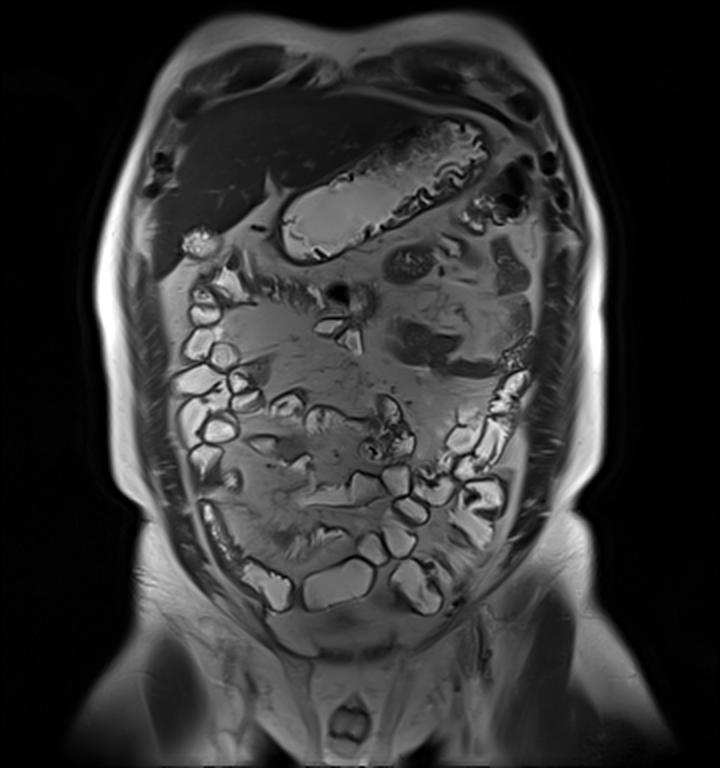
Magnetic resonance enterography at 3 T, coronal T2 HASTE.
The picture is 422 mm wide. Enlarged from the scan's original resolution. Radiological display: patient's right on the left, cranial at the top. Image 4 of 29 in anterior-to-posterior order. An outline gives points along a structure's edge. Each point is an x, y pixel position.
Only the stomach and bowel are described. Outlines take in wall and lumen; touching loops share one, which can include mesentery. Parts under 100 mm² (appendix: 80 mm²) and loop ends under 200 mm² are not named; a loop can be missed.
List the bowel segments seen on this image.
The slice passes through the stomach on both sides of the midline, the small intestine (jejunum and ileum) on both sides of the midline, the transverse colon on both sides of the midline and the sigmoid colon.
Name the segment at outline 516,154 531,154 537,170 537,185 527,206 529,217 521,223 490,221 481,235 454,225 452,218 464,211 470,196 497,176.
Transverse colon.
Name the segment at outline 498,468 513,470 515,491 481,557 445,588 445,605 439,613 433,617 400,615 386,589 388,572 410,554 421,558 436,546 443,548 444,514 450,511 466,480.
Sigmoid colon.
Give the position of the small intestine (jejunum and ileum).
Outline 498,236 509,236 515,259 527,264 535,274 533,287 525,295 537,320 537,341 531,360 535,389 515,416 513,433 503,444 497,461 487,471 468,477 445,507 431,508 429,519 417,528 415,551 398,555 393,563 382,567 375,587 365,599 358,601 356,597 326,607 329,611 321,617 310,617 299,607 276,615 261,597 232,583 218,567 196,529 192,502 202,498 215,500 229,533 247,555 301,586 308,572 321,572 341,562 354,553 354,546 350,543 325,551 318,549 294,559 288,555 286,544 272,533 272,526 309,528 325,522 347,528 351,532 349,541 353,542 360,534 380,527 394,498 372,499 363,507 325,503 300,507 288,497 304,483 300,472 293,465 280,465 271,455 256,451 242,441 241,435 221,448 221,465 226,472 232,468 243,472 243,495 236,497 231,489 222,489 221,485 213,491 194,493 186,461 188,452 174,427 180,398 168,387 168,376 186,359 184,342 190,333 188,316 192,309 190,290 200,277 198,272 217,294 225,341 239,348 239,355 248,360 262,352 271,356 271,369 263,388 268,398 299,388 310,406 329,402 342,412 367,416 372,411 374,394 391,394 417,438 417,447 403,463 433,468 448,451 444,440 452,427 456,406 469,400 483,410 500,378 458,375 454,379 443,369 426,373 421,365 396,357 386,347 386,340 398,339 394,320 401,318 415,320 442,334 459,332 463,341 453,355 460,362 501,356 510,347 506,337 508,314 504,296 492,287 496,262 488,247, not counting the area inside outline 256,412 263,412 268,418 279,418 295,427 281,435 267,431 250,431 242,435 240,418 and outline 324,428 361,432 365,437 357,446 359,453 372,462 385,464 381,466 381,473 354,469 347,472 343,483 322,485 310,463 310,442 312,432; outline 330,316 349,318 356,330 359,322 365,336 365,353 361,359 354,361 347,351 327,337 312,335 312,322; outline 446,234 463,238 469,249 481,258 479,263 466,267 440,261 405,285 394,285 384,277 382,260 388,252 408,242 419,244 426,240 431,240 436,246 445,246.
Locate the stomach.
Outline 448,114 469,114 481,120 493,136 487,167 473,185 443,203 426,207 411,223 378,233 325,263 294,265 278,253 274,218 288,194 329,180 368,152 417,134.